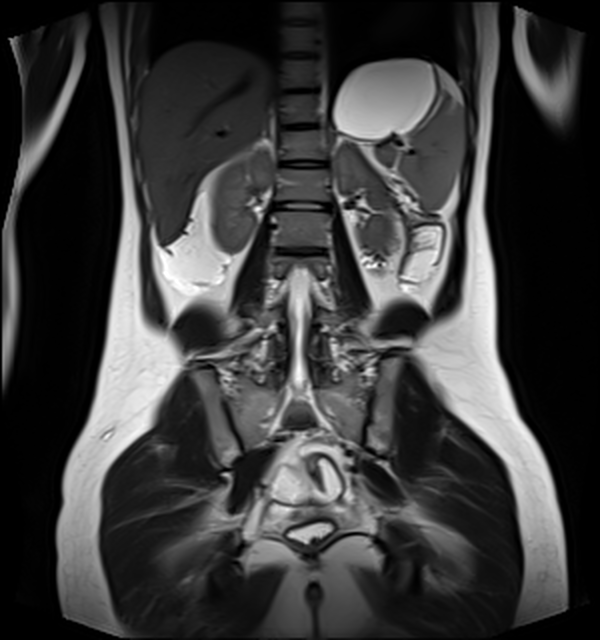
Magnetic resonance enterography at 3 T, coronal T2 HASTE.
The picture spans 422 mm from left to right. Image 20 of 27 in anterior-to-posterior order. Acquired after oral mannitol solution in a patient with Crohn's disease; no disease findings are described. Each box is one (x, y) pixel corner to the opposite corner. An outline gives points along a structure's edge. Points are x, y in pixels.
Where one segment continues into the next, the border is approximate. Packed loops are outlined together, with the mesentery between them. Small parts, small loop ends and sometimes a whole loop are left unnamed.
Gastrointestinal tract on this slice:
- Stomach: box (330, 56) to (439, 141)
- Small intestine (jejunum and ileum): box (362, 250) to (387, 275)
- Ascending colon: outline 198,192 205,192 209,198 213,237 219,249 229,256 229,263 219,285 197,295 182,295 162,279 158,250 182,231
- Descending colon: outline 388,180 407,184 421,209 426,214 437,216 445,226 443,253 431,279 411,293 402,291 396,279 400,260 406,251 406,226 386,187
- Sigmoid colon: box (270, 452) to (345, 507)
- Rectum: box (282, 516) to (337, 547)